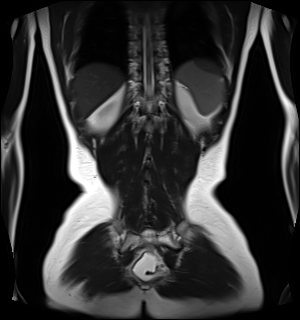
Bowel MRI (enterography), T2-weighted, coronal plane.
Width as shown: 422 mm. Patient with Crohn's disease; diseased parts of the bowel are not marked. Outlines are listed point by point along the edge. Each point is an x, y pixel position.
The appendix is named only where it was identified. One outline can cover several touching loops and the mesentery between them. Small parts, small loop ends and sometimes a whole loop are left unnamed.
This slice shows the rectum.
Rectum: outline (144, 251) (152, 251) (160, 259) (160, 264) (153, 278) (146, 282) (140, 280) (131, 271) (132, 265).